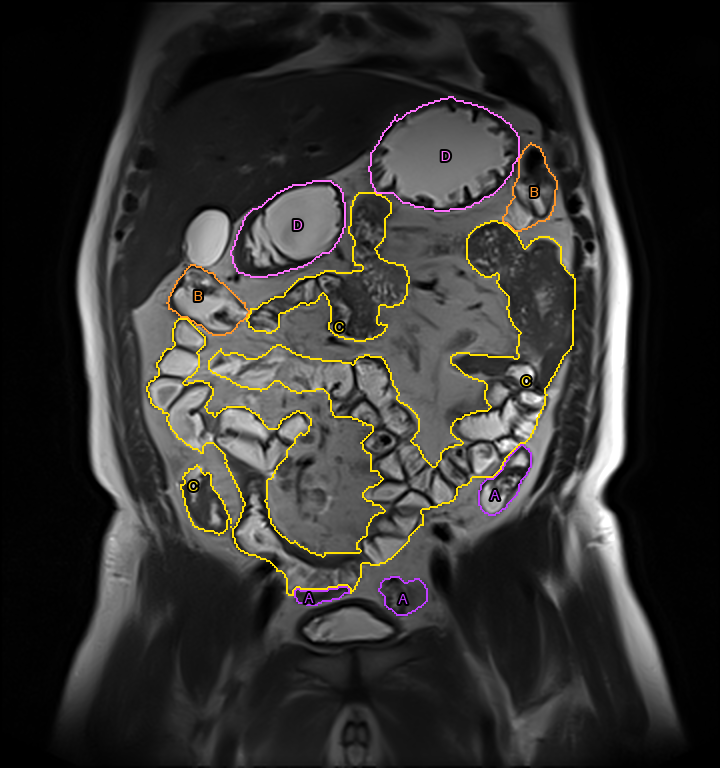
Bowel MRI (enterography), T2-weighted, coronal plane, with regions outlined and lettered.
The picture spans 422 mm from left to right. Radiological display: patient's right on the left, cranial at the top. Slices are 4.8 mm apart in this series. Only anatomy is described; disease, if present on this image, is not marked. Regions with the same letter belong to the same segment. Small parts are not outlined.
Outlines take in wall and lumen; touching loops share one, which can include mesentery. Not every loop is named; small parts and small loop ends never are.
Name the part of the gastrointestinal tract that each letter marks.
A: sigmoid colon
B: transverse colon
C: small intestine
D: stomach